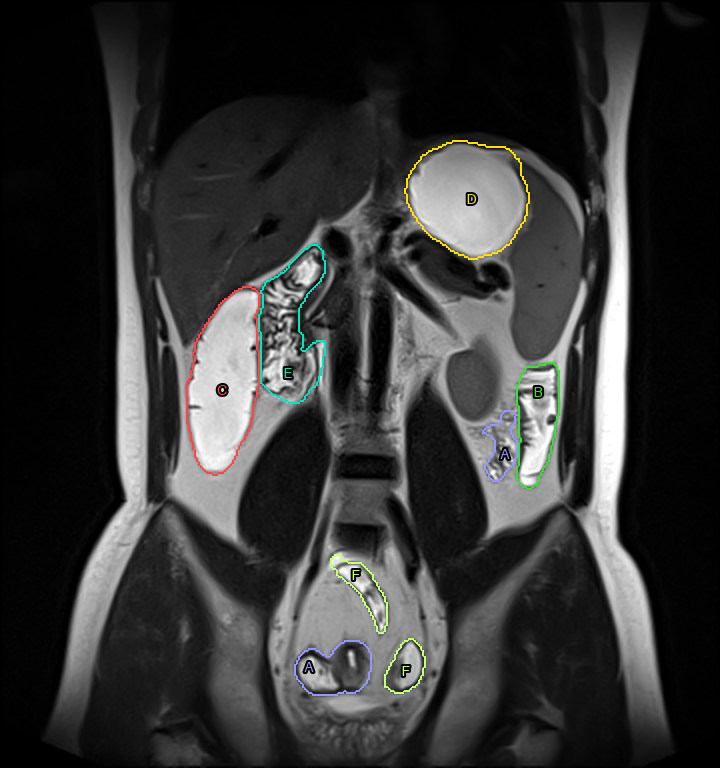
Bowel MRI (enterography), T2-weighted, coronal plane, with regions outlined and lettered.
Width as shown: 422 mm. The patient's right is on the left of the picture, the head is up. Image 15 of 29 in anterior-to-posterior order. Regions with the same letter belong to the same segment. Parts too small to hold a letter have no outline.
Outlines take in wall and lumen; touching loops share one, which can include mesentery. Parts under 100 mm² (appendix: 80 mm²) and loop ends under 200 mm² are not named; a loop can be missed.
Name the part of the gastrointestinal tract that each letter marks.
A: jejunum/ileum
B: descending colon
C: ascending colon
D: stomach
E: duodenum
F: sigmoid colon